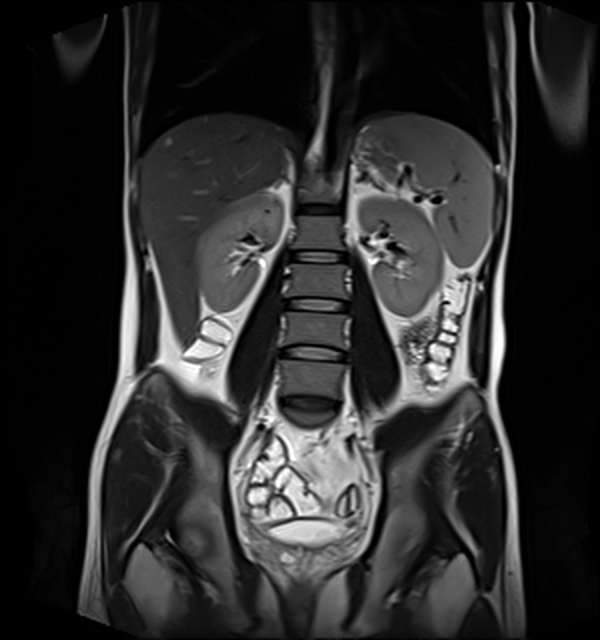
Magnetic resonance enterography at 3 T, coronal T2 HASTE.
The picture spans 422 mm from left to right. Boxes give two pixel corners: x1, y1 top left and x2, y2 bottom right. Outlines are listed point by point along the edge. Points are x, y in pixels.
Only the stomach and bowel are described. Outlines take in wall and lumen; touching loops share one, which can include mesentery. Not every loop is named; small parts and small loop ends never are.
Bowel segments:
- Small intestine: box x1=244 y1=428 x2=323 y2=523; outline 426,316 435,322 435,333 425,344 423,359 419,365 410,367 406,365 404,354 398,345 400,334 408,324
- Ascending colon: box x1=180 y1=314 x2=231 y2=379
- Descending colon: outline 458,272 467,272 471,276 467,309 461,318 451,371 439,393 430,395 422,385 418,366 424,359 426,344 436,333 440,288
- Sigmoid colon: box x1=322 y1=484 x2=361 y2=517